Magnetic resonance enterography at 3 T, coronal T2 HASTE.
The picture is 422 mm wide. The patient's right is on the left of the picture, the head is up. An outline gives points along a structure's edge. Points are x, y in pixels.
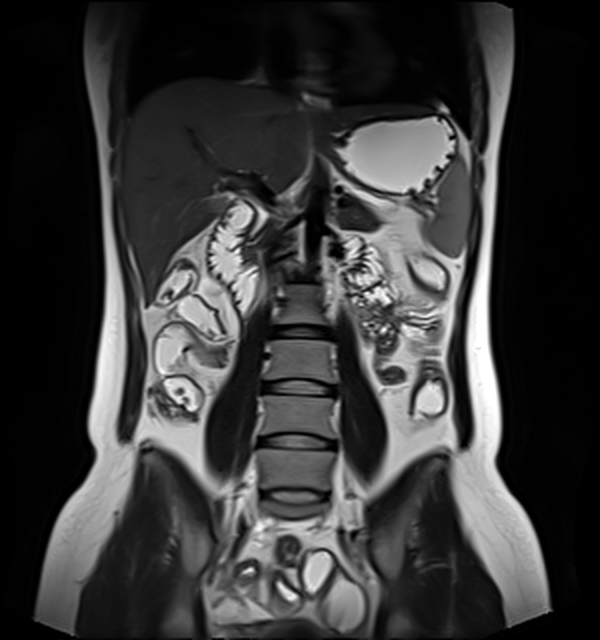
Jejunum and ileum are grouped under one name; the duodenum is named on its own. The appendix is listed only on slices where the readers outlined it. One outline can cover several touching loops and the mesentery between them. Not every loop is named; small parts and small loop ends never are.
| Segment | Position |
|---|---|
| stomach | outline 422,114 443,114 453,124 457,134 457,153 435,185 419,195 380,195 366,191 346,179 328,155 328,148 334,140 366,120 |
| duodenum | outline 236,198 251,202 257,210 257,219 249,234 249,255 261,266 265,280 265,289 245,323 238,321 226,288 206,271 208,234 |
| small intestine (jejunum and ileum) | outline 186,296 197,296 206,306 209,304 221,310 221,323 231,346 231,357 219,371 198,367 189,351 183,360 179,373 199,380 205,388 207,405 201,411 190,411 187,405 174,403 168,386 158,383 160,374 152,365 152,336 160,326 180,321 174,315 174,304, excluding the area inside outline 196,332 200,336 203,336 206,340 209,340 210,342 217,342 217,345 215,347 210,347 209,345 206,345 196,335; outline 218,568 229,568 229,583 260,608 280,607 270,591 270,576 276,570 283,570 303,588 303,609 287,619 270,617 257,623 216,625 212,621 212,608 204,601 204,580; outline 242,560 259,560 261,562 259,575 253,583 236,583 234,581 236,577 234,568; outline 350,238 361,238 379,250 385,277 399,290 402,306 421,308 433,304 439,322 435,333 425,343 416,343 400,333 395,351 387,358 388,364 405,370 407,377 403,383 386,385 378,379 374,369 374,344 364,339 360,310 350,303 342,277 346,263 344,244 |
| appendix | outline 150,406 155,408 155,411 159,416 159,421 163,424 163,429 161,431 158,431 152,425 152,420 148,415 148,408 |
| ascending colon | outline 156,384 167,386 171,401 187,406 189,413 195,416 195,421 178,423 160,417 150,395 152,386; outline 158,294 167,294 168,296 171,296 171,299 173,300 171,307 168,307 167,309 158,309 157,307 154,307 152,300 154,299 154,296 157,296 |
| transverse colon | outline 180,258 189,260 201,274 201,279 195,291 190,289 185,297 174,303 171,295 158,293 158,286 170,266 |
| descending colon | outline 414,252 425,252 447,268 449,287 441,301 424,293 408,275 406,256; outline 422,358 435,360 441,366 447,386 447,407 439,417 414,425 408,413 410,392 |
| sigmoid colon | outline 288,534 297,536 301,542 295,567 280,565 274,555 276,540; outline 314,546 325,546 367,592 369,617 363,629 355,635 336,633 324,619 318,602 300,585 300,558 |